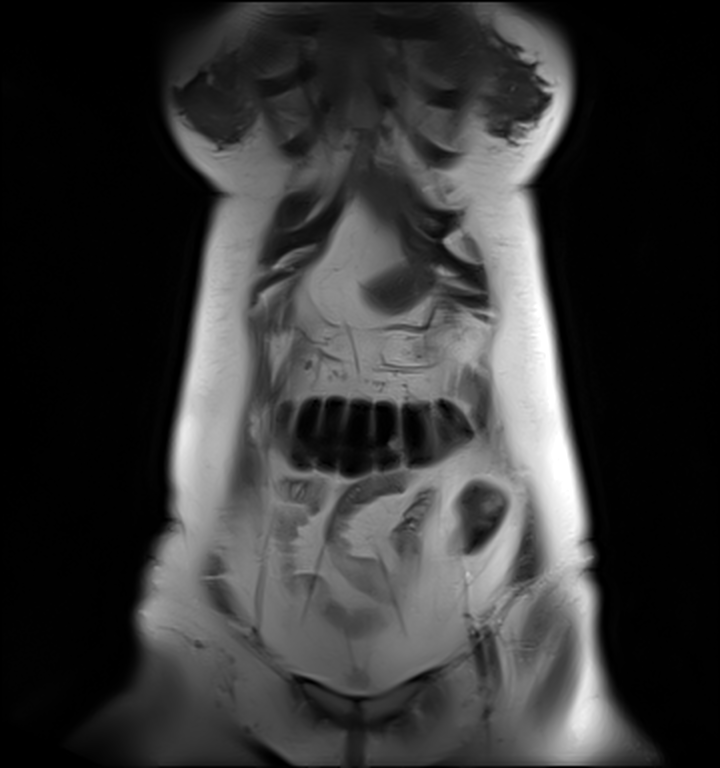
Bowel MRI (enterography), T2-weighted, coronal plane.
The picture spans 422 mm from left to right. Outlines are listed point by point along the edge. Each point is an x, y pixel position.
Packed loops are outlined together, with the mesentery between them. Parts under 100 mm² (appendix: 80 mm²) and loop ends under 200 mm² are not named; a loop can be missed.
The slice passes through the stomach, the small intestine (jejunum and ileum) on both sides, the transverse colon on both sides and the descending colon on the left side.
{"stomach": "outline (418, 262) (427, 266) (431, 277) (427, 289) (411, 305) (397, 311) (386, 311) (366, 299) (364, 288) (370, 282) (394, 270) (411, 268)", "small intestine (jejunum and ileum)": "outline (288, 480) (321, 482) (325, 488) (321, 507) (312, 513) (303, 503) (292, 501) (286, 495); outline (388, 470) (405, 474) (407, 487) (399, 493) (380, 495) (352, 513) (339, 530) (339, 539) (345, 545) (341, 549) (334, 547) (326, 539) (326, 528) (340, 494) (350, 484); outline (328, 604) (337, 604) (348, 614) (360, 610) (373, 612) (379, 618) (379, 625) (367, 635) (348, 635) (326, 615); outline (354, 558) (371, 558) (381, 564) (381, 569) (371, 574) (369, 591) (360, 589) (348, 577) (346, 570) (352, 567); outline (424, 488) (435, 490) (435, 503) (419, 528) (419, 551) (411, 557) (404, 557) (396, 551) (390, 536) (402, 521) (414, 496)", "transverse colon": "outline (310, 396) (387, 400) (398, 408) (408, 402) (431, 404) (441, 398) (463, 414) (471, 437) (427, 467) (402, 463) (387, 471) (372, 469) (359, 477) (319, 469) (300, 471) (262, 441) (260, 418) (268, 408) (284, 400) (299, 404)", "descending colon": "outline (474, 480) (499, 488) (507, 496) (507, 511) (495, 535) (481, 551) (464, 553) (462, 542) (466, 528) (460, 509) (460, 494)"}